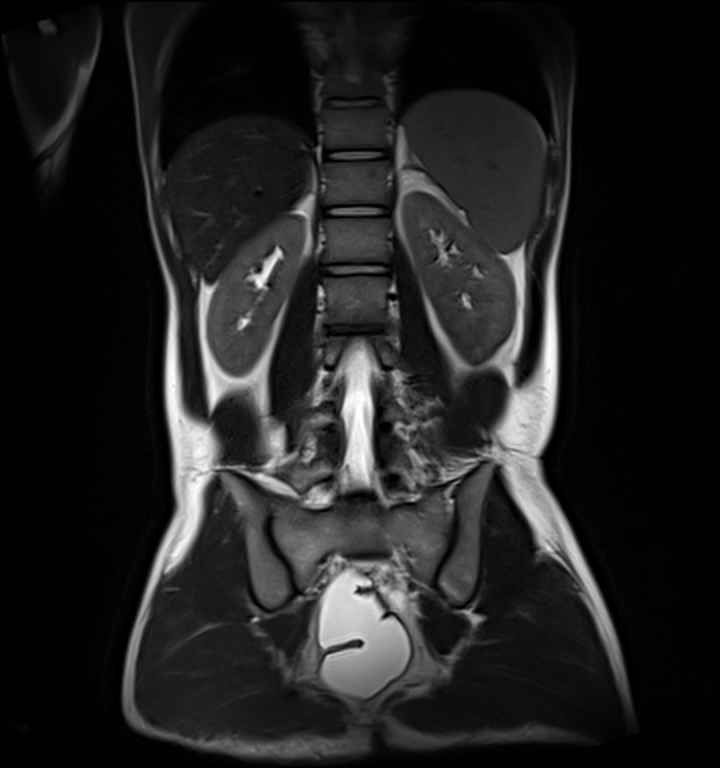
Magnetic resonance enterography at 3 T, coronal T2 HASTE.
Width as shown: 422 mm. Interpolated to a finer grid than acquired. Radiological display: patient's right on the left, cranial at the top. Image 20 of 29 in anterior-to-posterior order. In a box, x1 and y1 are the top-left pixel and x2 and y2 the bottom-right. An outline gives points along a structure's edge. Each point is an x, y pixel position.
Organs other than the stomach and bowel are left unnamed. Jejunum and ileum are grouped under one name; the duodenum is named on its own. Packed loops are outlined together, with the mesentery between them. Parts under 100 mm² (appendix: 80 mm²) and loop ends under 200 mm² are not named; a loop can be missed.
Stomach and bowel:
- Sigmoid colon: outline 372,582 401,590 405,607 396,613 375,595 358,595 354,591 354,588 365,588
- Rectum: box x1=314 y1=568 x2=413 y2=701